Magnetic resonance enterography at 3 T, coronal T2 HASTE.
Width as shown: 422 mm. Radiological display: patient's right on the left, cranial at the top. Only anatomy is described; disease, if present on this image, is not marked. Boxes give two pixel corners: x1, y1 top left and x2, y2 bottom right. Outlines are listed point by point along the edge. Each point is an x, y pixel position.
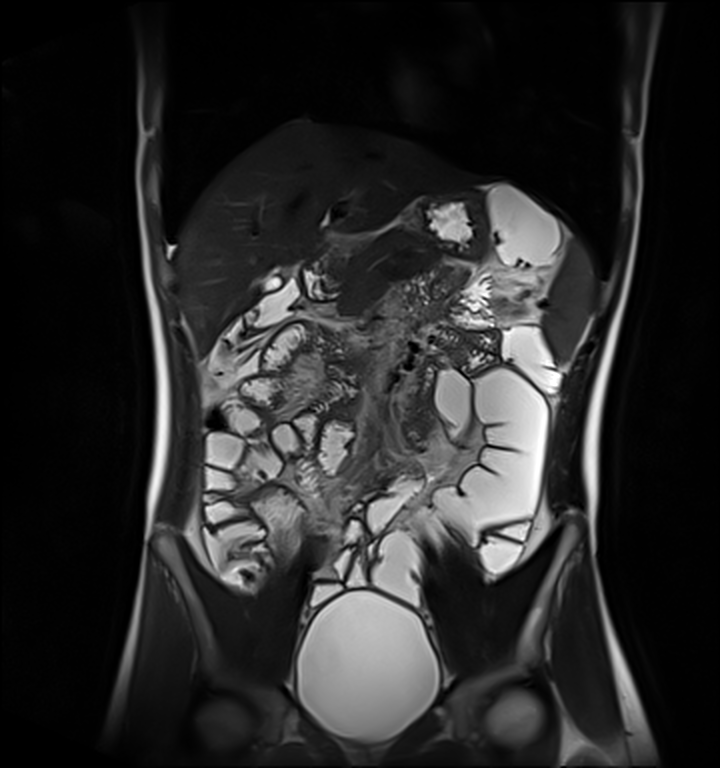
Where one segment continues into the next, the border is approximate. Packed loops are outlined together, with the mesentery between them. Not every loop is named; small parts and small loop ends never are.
This slice shows the stomach on both sides of the midline, the small intestine (jejunum and ileum) on both sides of the midline, the cecum to the right of the midline, the ascending colon to the right of the midline, the transverse colon to the right of the midline, the descending colon to the left of the midline and the sigmoid colon.
Stomach, 2 separate parts: box x1=298 y1=258 x2=339 y2=303; box x1=420 y1=190 x2=491 y2=261.
The small intestine (jejunum and ileum) lies in 4 separate regions: outline 290,318 319,322 337,334 351,367 359,374 363,399 353,418 357,437 341,473 322,479 315,495 303,496 309,512 305,535 308,540 316,534 325,536 327,555 317,569 306,571 293,551 282,553 259,591 248,595 228,589 214,573 223,572 236,558 255,556 266,549 262,543 266,537 262,518 236,499 240,487 238,472 248,442 230,429 218,402 242,378 256,375 264,338, not counting the area inside outline 304,354 315,354 323,362 319,393 291,417 278,419 276,416 286,407 286,378 294,362 and outline 288,466 291,468 291,479 293,480 293,487 291,485 288,485 287,483 284,483 283,481 280,481 280,478 282,477 282,474 286,471 286,468; outline 406,462 421,464 433,481 377,538 365,570 367,587 344,589 325,603 308,607 310,588 317,586 320,578 334,577 330,564 342,545 340,534 346,508 376,470 384,464 395,468; outline 442,264 491,274 491,303 499,322 499,363 484,365 473,374 475,379 466,377 451,363 437,370 429,396 435,425 427,436 425,449 414,451 402,435 402,420 406,408 422,391 420,366 428,355 432,326 444,315 444,306 436,303 425,309 410,309 404,284; box x1=472 y1=522 x2=531 y2=573.
The cecum is seen at outline 222,498 239,500 261,518 265,528 261,543 265,549 255,555 236,557 223,571 214,571 202,549 198,524 200,508.
Ascending colon, 2 separate parts: outline 214,402 221,404 229,429 245,440 245,453 235,470 237,489 233,497 222,497 200,507 202,410; box x1=250 y1=278 x2=301 y2=329.
The transverse colon lies at outline 250,306 251,327 271,328 263,334 257,348 259,369 251,377 244,375 229,389 218,389 204,369 204,360 218,334.
The descending colon appears in 2 parts: box x1=486 y1=178 x2=563 y2=273; outline 518,324 541,326 555,367 561,374 559,389 549,405 523,375 506,365 500,357 502,326.
Sigmoid colon: outline 448,364 472,380 484,366 505,364 513,368 549,406 551,437 535,519 531,523 516,521 490,527 471,551 459,543 443,551 424,549 423,607 412,609 372,589 366,570 378,538 421,506 428,499 430,488 453,484 464,468 478,463 484,428 476,423 465,445 456,449 448,443 432,411 436,374.